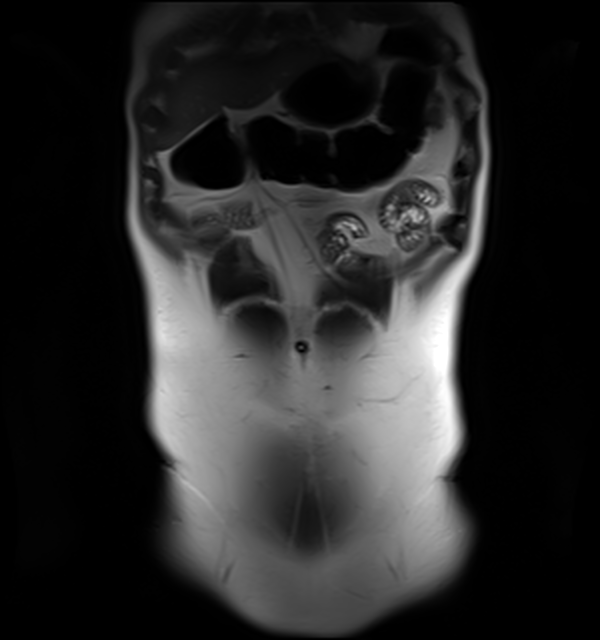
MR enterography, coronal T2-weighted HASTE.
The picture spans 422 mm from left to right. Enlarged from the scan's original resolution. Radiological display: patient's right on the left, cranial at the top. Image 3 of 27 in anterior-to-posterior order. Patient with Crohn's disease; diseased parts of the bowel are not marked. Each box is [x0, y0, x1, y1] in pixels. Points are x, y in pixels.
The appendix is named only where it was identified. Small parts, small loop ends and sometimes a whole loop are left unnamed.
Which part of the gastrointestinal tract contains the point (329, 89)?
Stomach.
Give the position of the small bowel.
Box [320, 212, 365, 265]; box [376, 180, 441, 251].
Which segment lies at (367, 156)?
Transverse colon.
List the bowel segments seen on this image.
This slice shows the stomach, the small bowel and the transverse colon on both sides.